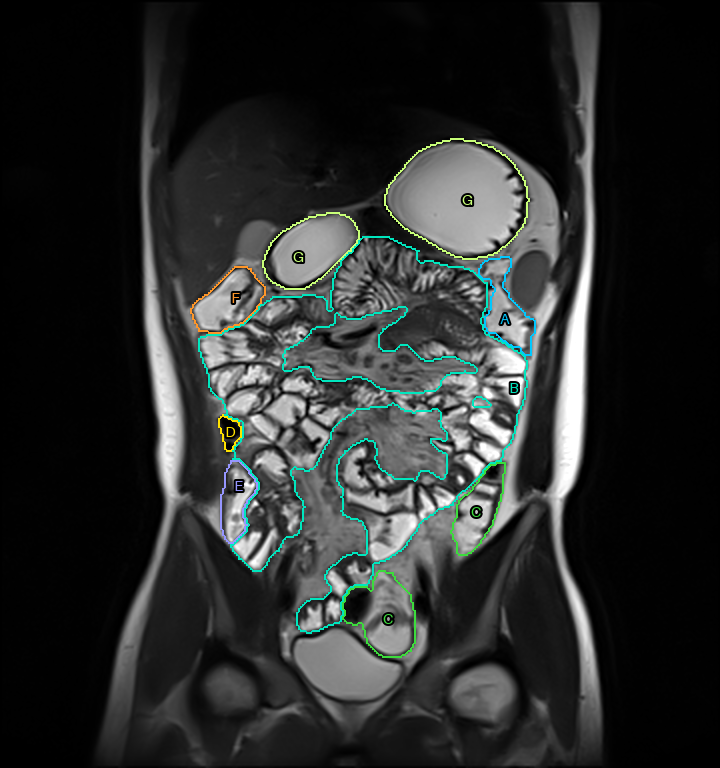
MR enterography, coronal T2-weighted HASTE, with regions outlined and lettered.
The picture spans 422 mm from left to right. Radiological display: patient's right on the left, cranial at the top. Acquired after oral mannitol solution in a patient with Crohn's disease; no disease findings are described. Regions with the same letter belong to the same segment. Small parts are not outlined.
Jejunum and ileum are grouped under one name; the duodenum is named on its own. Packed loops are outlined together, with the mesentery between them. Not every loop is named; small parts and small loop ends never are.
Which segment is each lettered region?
A: descending colon
B: small intestine
C: sigmoid colon
D: ascending colon
E: cecum
F: transverse colon
G: stomach